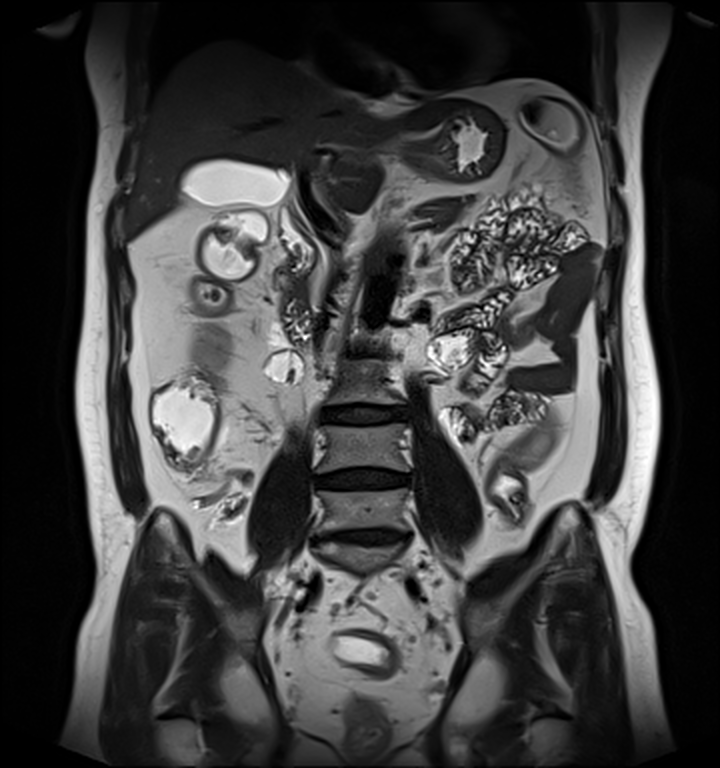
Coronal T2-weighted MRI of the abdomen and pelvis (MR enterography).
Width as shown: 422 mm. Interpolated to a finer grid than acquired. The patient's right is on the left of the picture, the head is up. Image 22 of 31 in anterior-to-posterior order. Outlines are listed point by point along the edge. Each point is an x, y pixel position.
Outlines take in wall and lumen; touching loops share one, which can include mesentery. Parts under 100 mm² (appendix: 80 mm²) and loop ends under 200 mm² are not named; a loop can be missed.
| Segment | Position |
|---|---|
| stomach | outline (480, 106) (493, 110) (507, 130) (501, 163) (487, 179) (471, 185) (440, 179) (434, 167) (438, 132) (452, 116) |
| duodenum | outline (280, 206) (287, 206) (291, 215) (303, 224) (305, 233) (319, 252) (315, 269) (307, 277) (294, 279) (289, 284) (295, 297) (313, 312) (311, 353) (305, 361) (294, 351) (282, 329) (278, 317) (278, 292) (272, 287) (272, 274) (286, 259) (278, 239) |
| small bowel | outline (230, 494) (241, 494) (247, 500) (245, 509) (233, 523) (212, 523) (214, 504); outline (272, 322) (279, 324) (279, 329) (285, 332) (287, 345) (305, 364) (305, 373) (299, 383) (274, 383) (264, 375) (264, 362) (270, 355) (268, 340); outline (534, 182) (541, 184) (541, 195) (552, 212) (583, 224) (589, 239) (599, 244) (599, 255) (591, 268) (597, 289) (581, 323) (573, 330) (577, 383) (571, 393) (556, 395) (549, 415) (531, 429) (506, 427) (473, 445) (460, 445) (440, 427) (438, 412) (460, 402) (483, 408) (494, 394) (470, 399) (458, 389) (457, 377) (438, 381) (428, 367) (426, 344) (432, 337) (436, 316) (468, 301) (458, 297) (450, 285) (444, 257) (446, 242) (460, 226) (471, 222) (490, 198) (531, 188), not counting the area inside outline (498, 270) (501, 270) (501, 275) (503, 276) (501, 281) (496, 279) (496, 272), outline (552, 278) (553, 281) (547, 286) (547, 293) (541, 296) (541, 303) (535, 311) (520, 313) (515, 323) (508, 321) (510, 318) (506, 315) (506, 306) (518, 294) (545, 284) and outline (536, 342) (545, 344) (553, 354) (553, 359) (535, 363) (512, 363) (514, 354) |
| appendix | outline (230, 468) (249, 468) (253, 470) (251, 485) (244, 487) (235, 477) (226, 475) |
| cecum | outline (166, 456) (193, 456) (205, 460) (207, 471) (216, 478) (224, 472) (229, 477) (225, 481) (208, 479) (201, 483) (184, 483) (168, 467) |
| ascending colon | outline (206, 324) (221, 328) (229, 336) (227, 361) (219, 372) (223, 389) (219, 392) (221, 425) (217, 439) (205, 459) (193, 455) (164, 457) (150, 429) (148, 398) (158, 386) (190, 373) (194, 365) (192, 348); outline (238, 210) (259, 210) (265, 214) (269, 239) (259, 246) (257, 271) (233, 288) (233, 309) (221, 317) (202, 317) (194, 311) (190, 297) (190, 280) (202, 273) (194, 257) (198, 234) (222, 214) |
| transverse colon | outline (540, 96) (555, 96) (571, 102) (579, 121) (542, 125) (530, 137) (520, 127) (518, 112) (524, 102) |
| descending colon | outline (550, 414) (559, 420) (561, 433) (547, 459) (523, 474) (527, 482) (527, 497) (496, 507) (484, 493) (484, 478) (490, 464) (504, 448) (541, 424); outline (574, 120) (585, 128) (579, 201) (572, 199) (566, 191) (562, 176) (556, 171) (548, 152) (532, 139) (542, 126) (569, 124) |
| sigmoid colon | outline (348, 628) (365, 628) (389, 638) (379, 644) (373, 659) (362, 665) (359, 671) (340, 665) (328, 645) (334, 632); outline (526, 498) (531, 511) (525, 523) (521, 527) (510, 527) (498, 508) |
| rectum | outline (352, 694) (377, 700) (391, 724) (389, 745) (371, 759) (354, 759) (342, 745) (346, 731) (344, 706); outline (384, 640) (395, 644) (401, 665) (389, 679) (372, 679) (360, 668) (374, 659) |